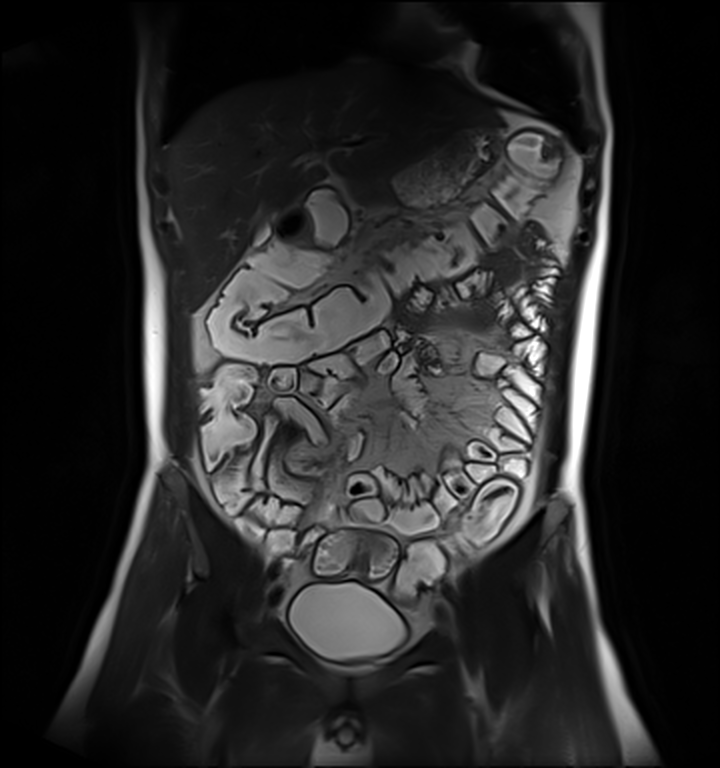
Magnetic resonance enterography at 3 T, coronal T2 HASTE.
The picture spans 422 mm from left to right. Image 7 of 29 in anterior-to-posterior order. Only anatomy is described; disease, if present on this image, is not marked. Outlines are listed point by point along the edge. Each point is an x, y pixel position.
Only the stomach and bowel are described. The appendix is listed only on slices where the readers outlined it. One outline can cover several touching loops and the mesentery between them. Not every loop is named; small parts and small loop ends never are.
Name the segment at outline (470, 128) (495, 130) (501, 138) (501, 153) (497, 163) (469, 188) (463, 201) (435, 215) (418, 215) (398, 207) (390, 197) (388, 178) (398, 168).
Stomach.
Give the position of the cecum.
Outline (244, 412) (249, 412) (259, 424) (257, 449) (228, 459) (217, 471) (206, 475) (198, 459) (198, 422).
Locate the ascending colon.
Outline (222, 358) (243, 360) (257, 366) (261, 370) (259, 389) (243, 413) (198, 421) (198, 378).
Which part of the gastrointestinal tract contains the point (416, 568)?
Sigmoid colon.
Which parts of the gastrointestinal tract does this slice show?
Seen on this image: the stomach, the small bowel on both sides of the midline, the cecum to the right of the midline, the ascending colon to the right of the midline, the transverse colon on both sides of the midline, the descending colon to the left of the midline and the sigmoid colon.